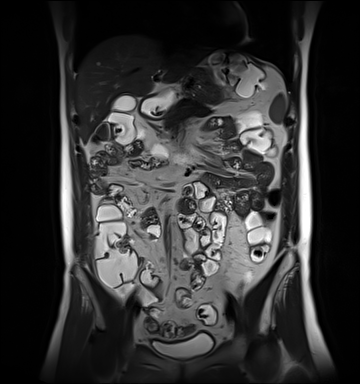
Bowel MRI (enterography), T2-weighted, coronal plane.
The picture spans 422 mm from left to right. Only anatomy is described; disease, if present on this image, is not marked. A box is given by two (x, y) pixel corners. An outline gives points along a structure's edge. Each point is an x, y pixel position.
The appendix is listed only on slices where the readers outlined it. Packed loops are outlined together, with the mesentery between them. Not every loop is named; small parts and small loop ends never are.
The slice passes through the stomach on both sides of the midline, the duodenum to the left of the midline, the jejunum/ileum on both sides of the midline, the cecum to the right of the midline, the ascending colon to the right of the midline, the transverse colon on both sides of the midline, the descending colon to the left of the midline and the sigmoid colon.
The stomach lies in 2 separate regions: box (138, 89)-(178, 120); box (182, 63)-(222, 103).
The duodenum is seen at outline (213, 116) (226, 118) (224, 124) (214, 129) (202, 131) (200, 129) (201, 126) (207, 119).
The jejunum/ileum appears in 5 parts: outline (138, 140) (143, 143) (143, 151) (141, 154) (143, 158) (155, 157) (158, 159) (167, 159) (170, 163) (167, 166) (146, 170) (139, 167) (131, 167) (126, 158) (119, 164) (108, 167) (108, 173) (103, 179) (107, 183) (117, 183) (121, 185) (123, 187) (123, 193) (137, 210) (135, 215) (128, 217) (125, 215) (124, 216) (123, 210) (117, 205) (112, 198) (101, 197) (91, 192) (89, 186) (88, 165) (91, 156) (97, 151) (101, 150) (106, 142) (111, 141) (118, 145) (126, 146); outline (140, 257) (149, 260) (153, 264) (153, 271) (161, 280) (159, 289) (162, 299) (155, 304) (161, 311) (158, 321) (162, 323) (166, 321) (173, 321) (181, 326) (194, 324) (195, 329) (192, 333) (172, 339) (166, 339) (157, 334) (149, 333) (143, 324) (145, 313) (143, 311) (137, 292) (134, 291) (124, 298) (120, 297) (115, 292) (115, 288) (119, 287) (123, 283) (133, 280) (138, 288) (142, 286) (139, 281) (138, 271) (140, 267); outline (127, 233) (134, 241) (134, 242) (131, 245) (133, 248) (131, 246) (128, 245) (125, 248) (125, 250) (122, 251) (117, 246) (120, 242) (121, 242) (125, 238); box (140, 207)-(161, 240); outline (221, 116) (233, 118) (237, 137) (242, 146) (261, 155) (265, 161) (271, 163) (274, 167) (274, 177) (263, 196) (264, 205) (261, 210) (249, 211) (244, 218) (244, 223) (233, 211) (228, 214) (225, 238) (220, 249) (221, 259) (218, 270) (206, 278) (201, 288) (191, 291) (193, 301) (191, 306) (180, 308) (175, 302) (175, 290) (179, 287) (192, 289) (190, 285) (192, 270) (183, 270) (179, 266) (186, 254) (183, 248) (182, 234) (177, 223) (178, 211) (176, 203) (182, 196) (184, 185) (199, 180) (206, 172) (224, 176) (224, 172) (220, 168) (221, 160) (228, 156) (237, 155) (236, 153) (227, 153) (223, 149) (223, 143) (216, 138) (215, 132) (210, 131) (225, 124) (227, 118), minus the area inside outline (228, 169) (232, 169) (235, 171) (239, 171) (245, 173) (240, 173) (237, 175) (234, 175) (230, 171) (228, 170), outline (212, 189) (216, 190) (217, 191) (222, 191) (222, 194) (221, 194) (219, 196) (218, 196) (213, 191) and outline (197, 210) (198, 210) (203, 214) (206, 214) (207, 215) (207, 219) (206, 220) (197, 211).
The cecum is seen at outline (128, 246) (135, 250) (139, 257) (139, 267) (136, 275) (130, 281) (110, 288) (98, 278) (94, 262) (104, 257) (113, 248) (117, 247) (124, 252).
The ascending colon occupies outline (101, 198) (112, 199) (122, 210) (127, 232) (115, 247) (111, 248) (104, 256) (94, 261) (92, 255) (92, 231) (95, 221) (95, 210).
The transverse colon appears in 4 parts: box (92, 111)-(145, 145); box (150, 143)-(169, 158); outline (215, 50) (226, 52) (232, 60) (237, 56) (244, 56) (249, 61) (261, 67) (266, 74) (264, 89) (258, 88) (251, 97) (242, 98) (236, 94) (232, 84) (225, 85) (221, 83) (205, 61) (207, 56); outline (252, 110) (257, 110) (262, 114) (263, 120) (267, 126) (245, 130) (239, 136) (236, 119) (240, 114).
The descending colon appears in 3 parts: outline (263, 127) (270, 127) (274, 131) (275, 142) (279, 147) (278, 153) (274, 157) (268, 157) (244, 147) (243, 143) (239, 140) (243, 132); box (245, 209)-(276, 263); box (265, 189)-(280, 208).
Sigmoid colon: box (196, 302)-(218, 326).